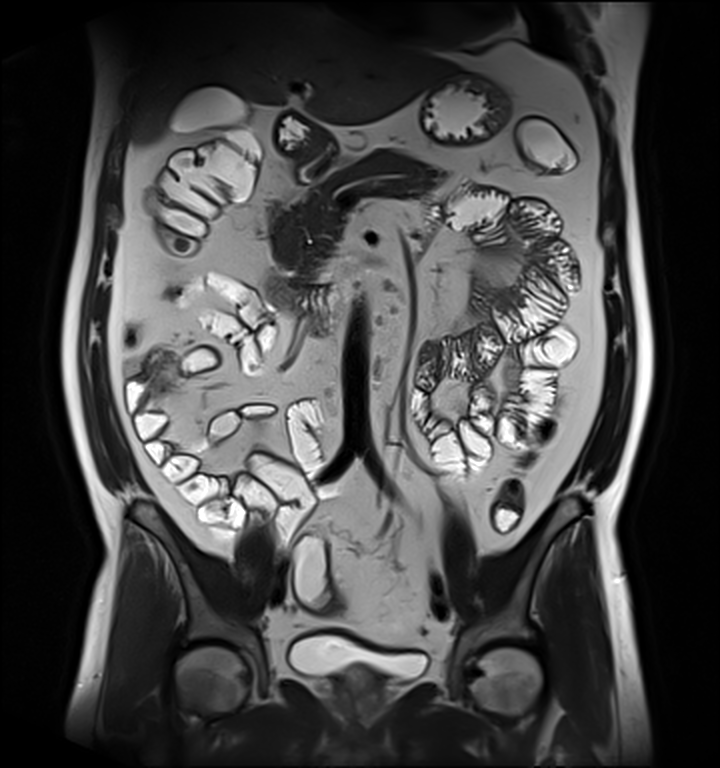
MR enterography, coronal T2-weighted HASTE.
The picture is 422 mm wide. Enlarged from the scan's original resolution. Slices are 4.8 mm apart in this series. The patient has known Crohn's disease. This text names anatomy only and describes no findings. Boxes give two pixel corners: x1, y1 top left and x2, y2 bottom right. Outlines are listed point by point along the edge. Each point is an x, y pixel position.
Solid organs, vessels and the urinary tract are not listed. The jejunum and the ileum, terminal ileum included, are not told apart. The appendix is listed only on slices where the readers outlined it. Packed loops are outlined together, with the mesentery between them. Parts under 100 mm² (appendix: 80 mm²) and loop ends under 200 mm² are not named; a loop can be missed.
{"stomach": "box x1=272 y1=108 x2=319 y2=159; box x1=418 y1=74 x2=511 y2=145", "duodenum": "outline 270,268 275,268 292,290 298,284 341,284 350,274 360,270 363,270 363,279 356,279 351,284 353,295 345,302 345,313 337,327 325,335 318,335 310,331 313,313 300,313 274,305 264,297 262,284; outline 318,124 337,136 339,153 333,167 321,179 309,185 298,185 292,175 292,166 296,158 303,158 318,147; outline 432,202 443,204 445,227 429,246 427,255 414,261 408,234 422,225 418,217 420,208", "small intestine": "outline 310,396 321,402 323,421 317,431 327,458 325,467 311,481 335,482 341,491 335,497 320,499 307,523 289,543 280,541 276,522 257,511 245,512 245,525 239,531 220,531 200,523 196,508 188,505 184,496 142,455 128,423 128,416 153,412 157,404 160,412 169,414 169,427 161,439 197,456 208,420 216,412 246,402 275,404 275,415 261,421 244,421 219,447 204,449 197,456 204,474 223,474 233,486 236,472 244,469 244,454 254,448 296,463 288,445 284,410 288,404; outline 216,270 251,282 261,297 281,312 273,320 277,339 265,354 265,367 257,377 244,375 234,348 196,323 198,314 208,308 235,312 236,306 231,299 216,293 211,287 194,293 189,303 170,301 160,293 162,288; box x1=176 y1=344 x2=221 y2=379; outline 468,180 503,186 512,196 531,194 543,198 559,214 565,241 575,250 583,278 581,289 569,298 565,312 565,325 577,334 579,351 559,374 555,415 542,413 535,420 523,449 504,447 494,441 491,459 475,475 438,479 414,461 404,439 412,366 440,341 440,336 455,336 474,327 474,314 464,313 472,274 509,286 524,269 528,257 519,237 509,249 494,251 476,249 467,235 444,229 442,202 448,194 456,193 458,184, not counting the area inside outline 510,350 519,356 521,373 515,393 504,399 490,387 486,376 502,363 502,356 and outline 446,378 461,380 467,392 465,409 457,417 444,417 432,407 432,394", "cecum": "outline 160,346 175,352 173,385 165,393 140,397 135,413 130,415 124,403 124,380 137,374 142,360", "ascending colon": "box x1=142 y1=136 x2=261 y2=259", "transverse colon": "outline 248,128 263,144 261,163 228,141 224,135 226,132", "descending colon": "box x1=514 y1=114 x2=579 y2=175; outline 542,414 551,414 561,424 561,433 541,453 532,453 526,446 532,441 530,432", "sigmoid colon": "box x1=292 y1=530 x2=347 y2=619; outline 526,448 532,454 539,454 539,461 523,474 527,507 519,525 505,537 500,537 490,533 488,502 514,469 512,458"}